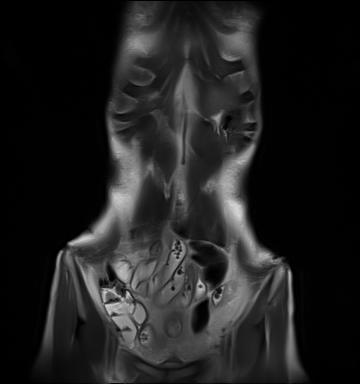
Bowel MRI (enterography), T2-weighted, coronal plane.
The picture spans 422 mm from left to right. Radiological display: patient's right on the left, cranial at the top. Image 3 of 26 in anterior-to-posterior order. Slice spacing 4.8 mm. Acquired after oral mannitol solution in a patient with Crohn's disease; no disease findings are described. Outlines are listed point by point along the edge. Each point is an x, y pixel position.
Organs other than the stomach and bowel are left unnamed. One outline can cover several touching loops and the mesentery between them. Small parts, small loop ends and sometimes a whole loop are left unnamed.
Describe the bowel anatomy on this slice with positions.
The stomach lies in 2 separate regions: outline 200,119 210,120 214,125 215,132 208,140 198,148 196,148 192,144 191,139 192,133; outline 233,108 240,108 242,110 243,119 234,129 226,132 221,128 220,123 224,114.
Small intestine, 3 separate parts: outline 157,238 161,240 163,245 163,252 157,266 159,268 167,260 171,240 180,239 184,242 187,249 185,260 189,264 196,263 199,266 204,273 204,282 207,287 205,297 192,301 181,311 183,328 176,336 169,336 164,329 164,322 171,311 170,309 165,306 157,306 151,296 142,296 133,291 132,293 116,278 115,271 110,262 111,256 118,253 123,255 134,268 141,261 145,261 151,256 150,249 156,245 155,240; outline 148,324 153,327 158,336 157,343 151,347 146,347 140,344; outline 205,299 209,302 208,321 203,329 200,330 197,334 193,335 190,332 191,325 189,315 192,309 199,302.
Cecum: outline 130,291 135,300 143,305 147,313 147,318 131,349 129,349 122,340 120,333 105,311 107,307 117,304.
The ascending colon occupies outline 106,264 110,265 115,278 128,290 128,292 112,306 104,305 99,298 99,275 102,267.
The sigmoid colon occupies outline 191,241 212,244 221,250 227,258 227,266 222,283 230,280 234,292 217,306 213,307 212,303 210,303 210,298 214,291 208,290 209,283 205,281 203,266 191,257 192,254 197,252 189,245.